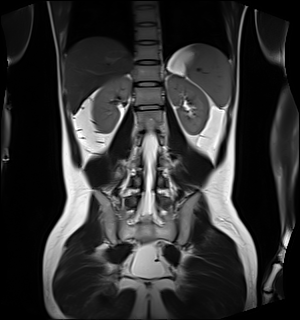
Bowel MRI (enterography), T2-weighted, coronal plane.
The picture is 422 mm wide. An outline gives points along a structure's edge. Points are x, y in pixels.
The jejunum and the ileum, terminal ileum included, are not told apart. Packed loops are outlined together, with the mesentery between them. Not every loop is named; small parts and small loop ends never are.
Stomach: outline 186,45 191,45 191,49 194,52 194,57 186,65 185,76 180,76 169,72 166,69 168,59 176,50.
The ascending colon is seen at outline 88,98 90,98 91,114 96,127 103,135 105,141 105,149 100,154 90,155 85,150 77,137 71,118 81,104.
The descending colon is seen at outline 211,106 216,106 223,109 225,113 221,134 217,144 210,154 206,154 198,148 196,141 209,117.
Rectum: outline 140,248 153,248 157,250 158,257 165,267 165,274 163,277 147,280 134,277 130,273 130,262 136,250.